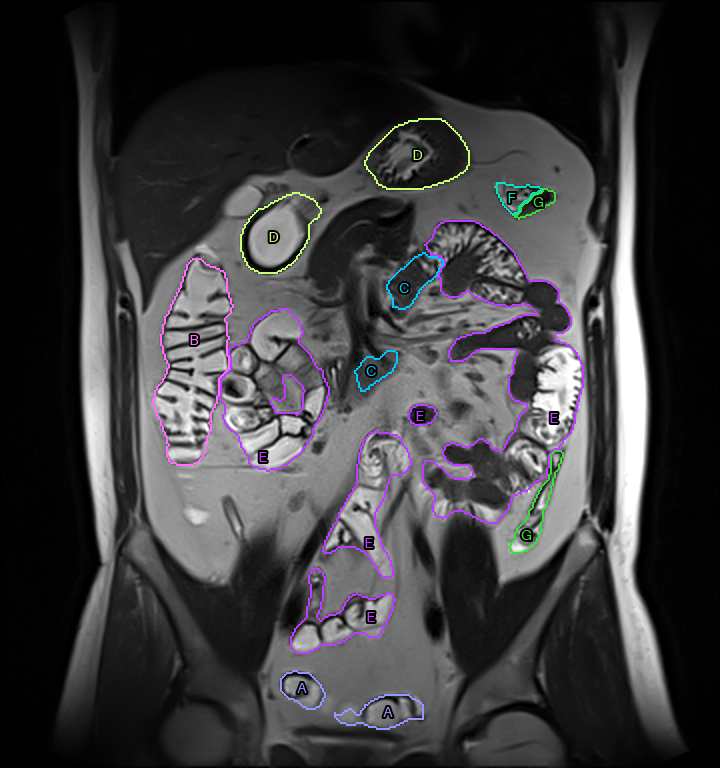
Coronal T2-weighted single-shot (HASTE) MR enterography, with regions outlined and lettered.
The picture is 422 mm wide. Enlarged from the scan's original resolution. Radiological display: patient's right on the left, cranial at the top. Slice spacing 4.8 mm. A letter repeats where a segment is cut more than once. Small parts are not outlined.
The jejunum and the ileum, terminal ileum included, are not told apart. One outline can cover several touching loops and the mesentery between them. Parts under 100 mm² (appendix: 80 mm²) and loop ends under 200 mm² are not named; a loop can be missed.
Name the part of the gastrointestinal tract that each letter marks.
A: sigmoid colon
B: ascending colon
C: duodenum
D: stomach
E: small intestine (jejunum and ileum)
F: transverse colon
G: descending colon